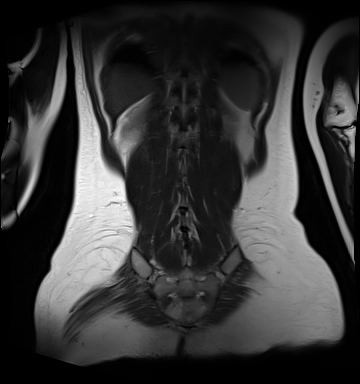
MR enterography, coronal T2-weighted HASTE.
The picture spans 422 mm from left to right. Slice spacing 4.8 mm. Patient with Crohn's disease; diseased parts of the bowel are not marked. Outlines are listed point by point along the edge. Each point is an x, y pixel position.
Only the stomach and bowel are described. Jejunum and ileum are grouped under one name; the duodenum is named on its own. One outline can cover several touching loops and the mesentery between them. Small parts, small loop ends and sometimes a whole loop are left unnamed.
This image shows no part of the stomach, small intestine, colon or rectum.